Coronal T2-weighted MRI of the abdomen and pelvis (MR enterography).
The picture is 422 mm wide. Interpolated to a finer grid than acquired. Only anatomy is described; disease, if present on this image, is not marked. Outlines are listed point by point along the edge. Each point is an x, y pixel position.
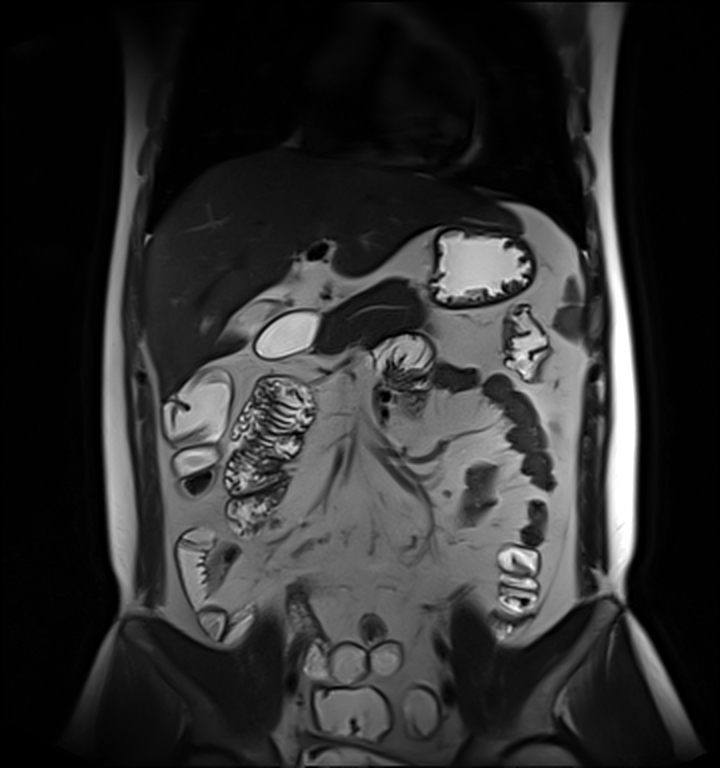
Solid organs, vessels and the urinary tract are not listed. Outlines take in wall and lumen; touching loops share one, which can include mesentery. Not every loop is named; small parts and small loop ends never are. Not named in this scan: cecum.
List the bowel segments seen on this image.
The slice passes through the stomach on both sides of the midline, the duodenum, the small intestine on both sides of the midline, the ascending colon to the right of the midline, the descending colon to the left of the midline and the sigmoid colon.
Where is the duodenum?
Outline (408, 332) (425, 334) (435, 346) (435, 357) (427, 371) (417, 377) (396, 373) (390, 367) (389, 355) (374, 353) (380, 342).
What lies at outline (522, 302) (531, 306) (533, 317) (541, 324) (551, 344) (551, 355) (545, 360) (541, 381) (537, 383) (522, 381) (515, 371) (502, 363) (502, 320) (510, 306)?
Descending colon.
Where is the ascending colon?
Outline (210, 366) (219, 366) (231, 374) (231, 415) (219, 440) (221, 459) (215, 481) (205, 493) (184, 497) (178, 493) (170, 471) (174, 448) (162, 437) (160, 406) (186, 380).
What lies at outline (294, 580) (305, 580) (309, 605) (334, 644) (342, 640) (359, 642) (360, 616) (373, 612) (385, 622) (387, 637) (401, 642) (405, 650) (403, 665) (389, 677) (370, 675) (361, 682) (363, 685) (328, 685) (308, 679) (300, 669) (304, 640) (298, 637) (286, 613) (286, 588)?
Small intestine.
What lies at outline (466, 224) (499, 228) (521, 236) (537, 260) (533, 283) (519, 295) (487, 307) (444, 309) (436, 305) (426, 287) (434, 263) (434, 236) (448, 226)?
Stomach.